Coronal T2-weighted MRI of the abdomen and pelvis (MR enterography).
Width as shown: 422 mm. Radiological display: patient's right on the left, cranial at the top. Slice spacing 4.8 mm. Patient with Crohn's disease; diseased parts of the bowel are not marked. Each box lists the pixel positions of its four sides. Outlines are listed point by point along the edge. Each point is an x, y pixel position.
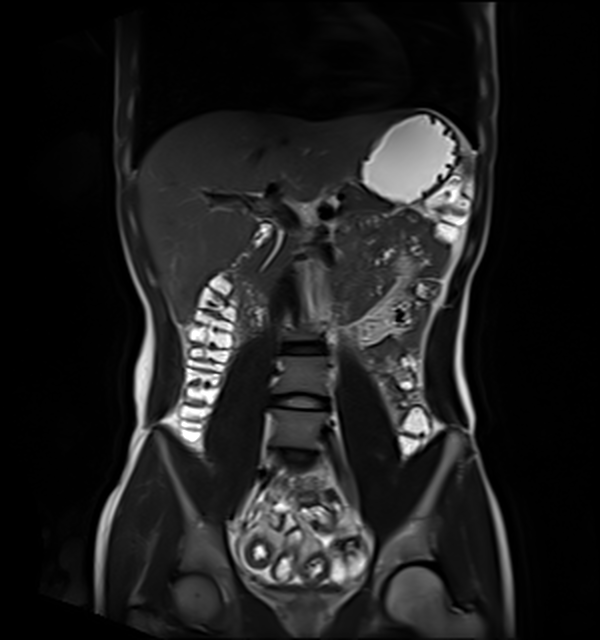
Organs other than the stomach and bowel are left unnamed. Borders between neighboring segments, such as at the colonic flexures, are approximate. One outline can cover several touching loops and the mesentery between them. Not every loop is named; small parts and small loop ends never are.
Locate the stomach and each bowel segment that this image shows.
The stomach lies at box left=356, top=110, right=459, bottom=205.
Duodenum, 2 separate parts: outline (266, 220) (275, 222) (275, 231) (279, 237) (271, 246) (263, 265) (249, 276) (267, 304) (265, 325) (261, 331) (252, 333) (242, 321) (240, 292) (234, 289) (234, 278) (226, 270) (234, 256) (246, 247) (252, 228); box left=336, top=224, right=359, bottom=251.
Small intestine, 3 separate parts: box left=244, top=536, right=271, bottom=569; outline (290, 476) (297, 478) (301, 487) (306, 490) (313, 490) (318, 494) (324, 490) (333, 490) (341, 500) (343, 509) (331, 532) (333, 541) (329, 547) (324, 547) (314, 539) (314, 530) (300, 515) (298, 504) (293, 499) (289, 500) (291, 513) (303, 532) (303, 539) (297, 546) (295, 569) (299, 570) (312, 554) (323, 552) (331, 560) (329, 569) (335, 581) (326, 579) (319, 583) (304, 583) (303, 579) (294, 577) (288, 583) (274, 581) (270, 575) (274, 556) (281, 554) (286, 547) (284, 534) (272, 529) (270, 525) (272, 502) (290, 495) (290, 488) (286, 485) (286, 478); outline (402, 208) (417, 210) (433, 222) (435, 231) (442, 238) (453, 241) (447, 271) (439, 280) (439, 295) (431, 302) (431, 311) (419, 342) (415, 405) (396, 409) (388, 390) (378, 383) (366, 363) (362, 340) (370, 330) (379, 336) (394, 329) (392, 306) (412, 297) (406, 286) (420, 266) (411, 257) (402, 255) (393, 264) (395, 281) (389, 291) (351, 325) (344, 323) (334, 311) (330, 274) (354, 244) (366, 243) (356, 227) (360, 214) (397, 212), minus the area inside outline (368, 264) (369, 264) (369, 271) (371, 272) (371, 277) (369, 279) (368, 279).
The ascending colon is seen at box left=180, top=270, right=237, bottom=443.
The transverse colon occupies outline (454, 174) (463, 178) (473, 194) (473, 201) (469, 217) (459, 228) (457, 237) (446, 239) (436, 231) (434, 222) (428, 219) (422, 202) (435, 194).
The sigmoid colon lies in 2 separate regions: box left=330, top=536, right=367, bottom=581; box left=396, top=404, right=431, bottom=457.